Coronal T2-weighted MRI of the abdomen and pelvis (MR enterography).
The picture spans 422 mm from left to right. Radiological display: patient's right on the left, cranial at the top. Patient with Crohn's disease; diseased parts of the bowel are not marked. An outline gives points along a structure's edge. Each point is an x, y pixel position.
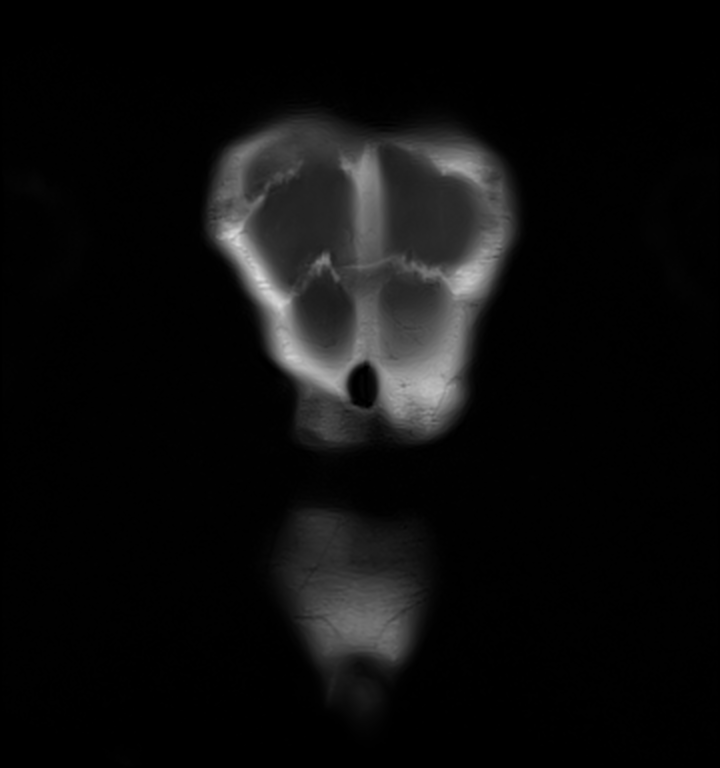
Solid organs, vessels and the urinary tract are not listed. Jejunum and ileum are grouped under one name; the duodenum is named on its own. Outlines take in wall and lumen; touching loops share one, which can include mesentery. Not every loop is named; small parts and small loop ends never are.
No stomach, small bowel, colon or rectum is identified on this slice.